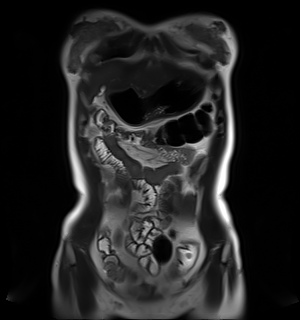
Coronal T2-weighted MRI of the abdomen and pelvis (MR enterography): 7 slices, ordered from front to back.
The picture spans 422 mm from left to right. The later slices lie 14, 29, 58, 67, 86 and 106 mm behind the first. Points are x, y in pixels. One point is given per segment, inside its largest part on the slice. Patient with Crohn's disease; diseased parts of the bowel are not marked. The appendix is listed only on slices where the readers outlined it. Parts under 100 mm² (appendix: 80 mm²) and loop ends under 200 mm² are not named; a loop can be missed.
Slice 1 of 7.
Stomach (182, 92), jejunum/ileum (99, 145), cecum (103, 239), transverse colon (191, 128), descending colon (188, 250), sigmoid colon (162, 248).
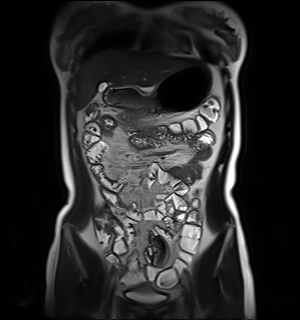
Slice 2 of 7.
Stomach (184, 89), jejunum/ileum (207, 139), cecum (101, 223), ascending colon (101, 209), transverse colon (209, 112), descending colon (192, 230), sigmoid colon (167, 279).
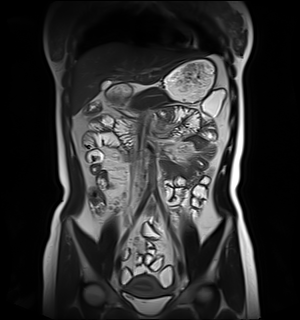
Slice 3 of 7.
Stomach (191, 81), duodenum (119, 94), jejunum/ileum (181, 112), cecum (98, 210), ascending colon (96, 197), transverse colon (212, 105), descending colon (199, 198), sigmoid colon (166, 277).
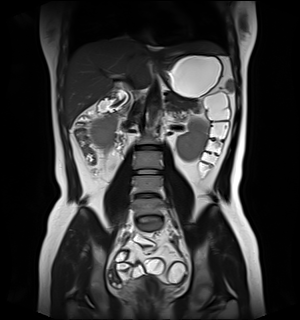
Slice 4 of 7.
Stomach (192, 76), duodenum (116, 101), jejunum/ileum (121, 257), ascending colon (80, 133), descending colon (217, 107), sigmoid colon (178, 271).
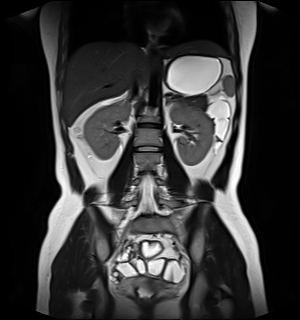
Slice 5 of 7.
Stomach (191, 75), jejunum/ileum (140, 263), descending colon (219, 110), sigmoid colon (171, 270), rectum (144, 290).
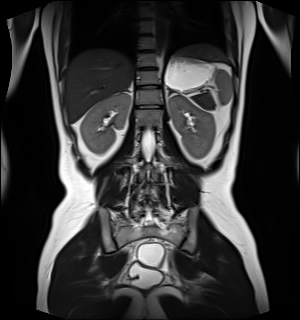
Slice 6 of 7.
Stomach (181, 74), rectum (144, 273).
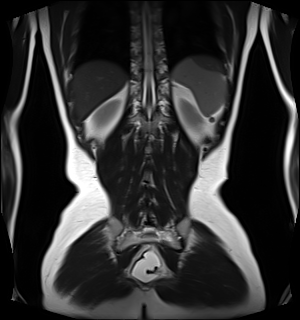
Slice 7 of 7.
Rectum (144, 269).
In order along the tract: stomach (slices 1, 2, 3, 4, 5 and 6); duodenum (slices 3 and 4); jejunum/ileum (slices 1, 2, 3, 4 and 5); cecum (slices 1, 2 and 3); ascending colon (slices 2, 3 and 4); transverse colon (slices 1, 2 and 3); descending colon (slices 1, 2, 3, 4 and 5); sigmoid colon (slices 1, 2, 3, 4 and 5); rectum (slices 5, 6 and 7).